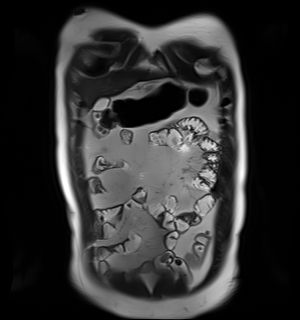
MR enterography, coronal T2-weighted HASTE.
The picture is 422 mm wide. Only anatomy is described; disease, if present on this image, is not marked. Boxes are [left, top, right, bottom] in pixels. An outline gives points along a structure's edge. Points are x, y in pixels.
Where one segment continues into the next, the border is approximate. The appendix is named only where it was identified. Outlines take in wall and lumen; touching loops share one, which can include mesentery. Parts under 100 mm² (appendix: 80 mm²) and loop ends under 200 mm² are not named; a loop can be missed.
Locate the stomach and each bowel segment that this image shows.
Seen on this image: the small intestine (jejunum and ileum) on both sides of the midline, the transverse colon on both sides of the midline and the sigmoid colon to the left of the midline.
Small intestine (jejunum and ileum), 5 separate parts: box [88, 177, 105, 193]; outline 100,156 102,156 112,164 123,159 128,163 128,168 126,171 124,171 120,167 113,167 108,168 99,173 95,173 92,171 92,165 94,160; outline 191,116 200,118 206,124 209,130 208,136 216,141 221,147 216,183 216,188 219,195 211,209 202,217 201,222 191,226 185,232 182,233 177,239 176,245 173,249 174,253 185,261 188,269 193,275 192,281 188,285 184,274 174,273 171,270 156,272 152,269 146,272 130,275 129,273 131,270 138,270 144,262 151,261 166,250 163,240 167,231 160,227 145,210 130,208 123,210 120,220 112,222 115,226 115,232 113,235 106,239 101,239 98,237 94,228 94,210 123,203 131,197 131,195 138,187 142,187 147,193 146,205 158,203 165,196 174,195 177,199 175,212 177,215 183,212 193,211 193,206 196,200 207,192 206,190 197,188 192,183 193,179 197,176 198,172 206,162 202,157 203,151 197,145 190,145 189,150 186,153 181,153 168,145 153,145 148,140 148,136 151,131 156,131 160,128 166,127 172,122; outline 130,231 138,234 141,237 142,240 139,248 135,252 127,254 113,252 106,258 106,261 109,265 110,270 105,274 102,274 98,269 98,260 96,255 97,248 99,246 109,246 122,242 129,235; box [119, 129, 132, 144].
The transverse colon is seen at outline 166,82 181,85 187,89 205,89 208,91 208,98 203,105 197,107 187,102 183,108 174,112 169,117 154,123 137,127 117,126 111,129 107,134 100,137 97,137 92,132 92,128 94,126 91,117 92,112 109,108 114,99 117,98 130,97 139,99 147,96.
Sigmoid colon: outline 206,229 209,231 208,235 211,237 211,239 205,259 199,268 189,268 187,261 184,259 184,256 187,253 191,252 194,237 198,233 203,233.